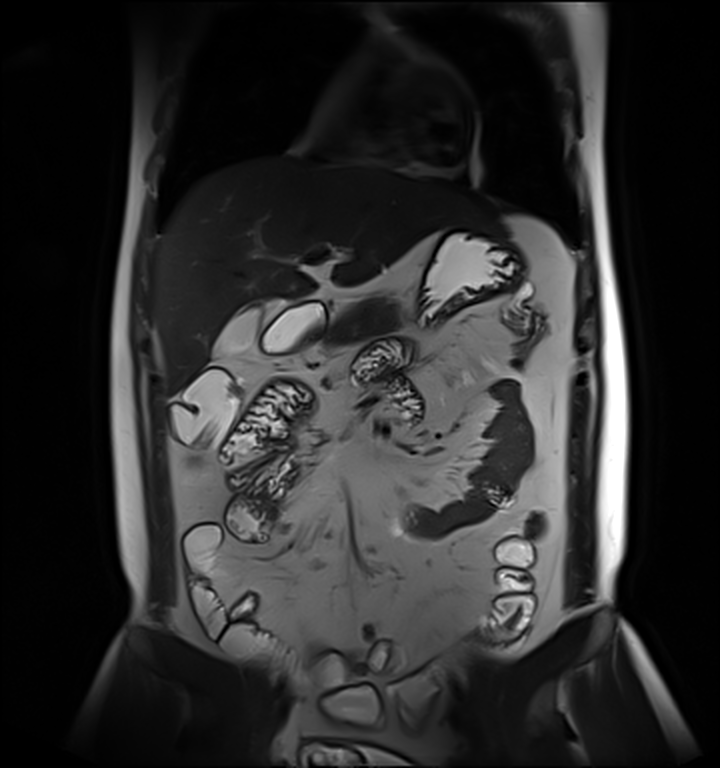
Coronal T2-weighted MRI of the abdomen and pelvis (MR enterography).
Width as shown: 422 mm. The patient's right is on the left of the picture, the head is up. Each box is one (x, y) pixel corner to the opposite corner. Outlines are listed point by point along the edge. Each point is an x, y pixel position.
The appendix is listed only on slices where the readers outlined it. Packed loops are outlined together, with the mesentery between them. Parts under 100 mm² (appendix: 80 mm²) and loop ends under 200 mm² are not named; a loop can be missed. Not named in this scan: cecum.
Seen on this image: the stomach on both sides of the midline, the jejunum/ileum on both sides of the midline, the ascending colon to the right of the midline, the transverse colon on both sides of the midline, the descending colon to the left of the midline and the sigmoid colon.
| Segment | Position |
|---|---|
| stomach | box (258, 300) to (327, 355); box (412, 228) to (527, 329) |
| jejunum/ileum | outline 272,376 303,380 319,400 317,413 295,430 295,459 301,475 281,502 269,539 265,543 244,543 226,533 209,577 226,606 246,590 261,596 255,619 293,652 293,661 285,665 234,661 204,635 186,597 180,551 180,538 186,528 202,520 222,521 230,490 216,457 216,446 228,435 260,386; outline 364,624 373,624 378,636 397,644 381,662 381,673 368,675 359,683 325,691 316,687 300,669 304,654 312,648 337,648 346,654 363,654 370,647 362,637; box (348, 336) to (425, 427); outline 502,378 513,378 521,384 521,397 535,428 535,463 523,476 515,503 477,525 456,529 437,541 398,535 396,528 406,506 441,508 461,498 468,489 468,472 490,447 482,430 498,407 488,395 488,388; outline 532,510 541,510 547,516 547,531 535,542 537,563 531,570 537,596 533,602 537,606 535,619 511,635 486,639 478,633 478,620 486,617 496,595 492,548 500,538 521,532 |
| ascending colon | outline 210,366 229,370 239,378 239,383 223,409 201,433 187,445 182,445 168,429 168,404 179,400 182,390 |
| transverse colon | outline 240,380 245,392 243,405 227,435 217,445 188,445 224,409; outline 486,348 503,350 505,359 501,367 487,377 480,375 481,381 475,387 470,385 463,391 454,389 454,378 469,368; outline 526,280 535,288 529,307 502,323 500,306 |
| descending colon | outline 526,626 533,626 533,629 530,629 523,636 521,643 517,647 510,647 509,649 498,649 493,645 482,645 480,640 474,637 474,628 477,630 477,635 480,638 497,640 498,638 511,636 520,628 525,628; outline 526,308 545,312 549,331 531,350 525,369 516,371 508,365 516,336 506,324 |
| sigmoid colon | box (316, 684) to (383, 727); outline 464,636 479,640 479,643 468,645 449,665 431,674 441,680 441,685 437,686 425,721 413,733 402,731 396,698 386,691 388,684 419,670 438,654 453,648 |